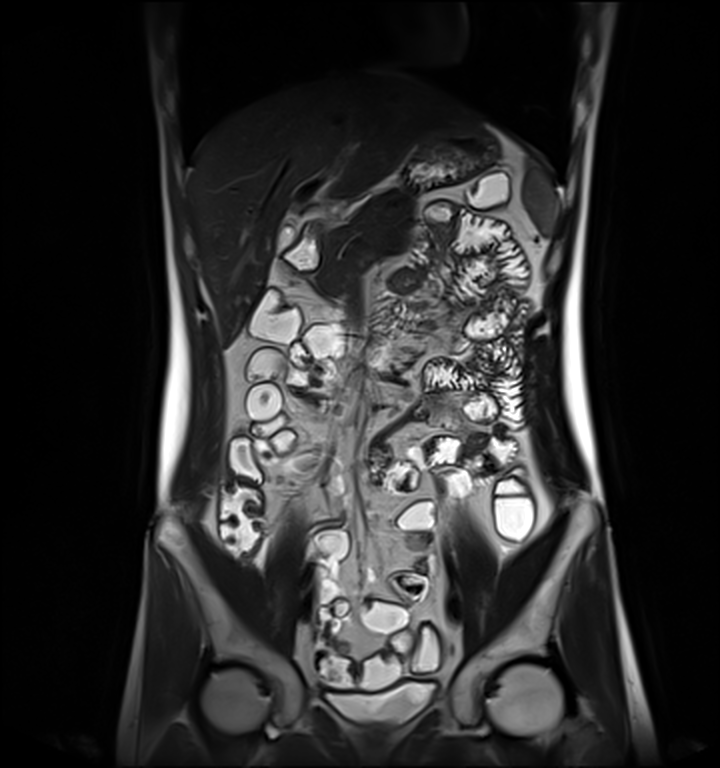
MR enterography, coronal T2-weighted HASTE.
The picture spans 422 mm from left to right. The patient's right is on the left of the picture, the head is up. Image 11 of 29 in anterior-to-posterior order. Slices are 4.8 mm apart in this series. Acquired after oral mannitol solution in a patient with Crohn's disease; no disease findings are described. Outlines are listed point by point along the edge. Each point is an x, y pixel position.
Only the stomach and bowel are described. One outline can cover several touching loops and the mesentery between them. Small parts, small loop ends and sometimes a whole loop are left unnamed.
This slice shows the stomach, the duodenum on the right side, the small intestine (jejunum and ileum) on both sides, the cecum on the right side, the ascending colon on the right side, the transverse colon on the left side, the descending colon on the left side and the sigmoid colon on the left side.
The stomach occupies outline 470,128 485,128 497,138 501,157 493,167 459,185 419,195 404,187 400,172 414,152.
The duodenum occupies outline 302,228 311,230 319,240 323,256 319,269 311,275 296,275 278,259 280,252 298,237.
The small intestine (jejunum and ileum) appears in 4 parts: outline 316,322 343,324 365,342 365,347 339,360 341,377 325,413 285,392 289,423 299,434 295,453 313,452 319,460 317,473 296,475 286,471 281,463 262,467 248,435 244,411 248,389 244,377 246,360 256,348 273,346 285,350; outline 334,520 343,522 351,536 351,549 337,574 337,585 349,600 351,609 337,639 347,644 349,655 354,660 361,660 386,645 385,635 372,633 360,623 364,598 373,596 395,600 396,596 386,581 388,576 411,568 420,556 428,552 433,552 437,558 437,569 431,578 427,597 409,608 409,631 413,632 417,626 417,639 411,653 405,654 403,675 387,689 375,693 332,689 322,683 314,669 318,580 306,553 306,544 314,526 331,524; outline 436,198 447,198 505,220 525,250 531,268 525,290 531,309 523,342 527,425 515,434 519,453 511,467 488,479 463,501 440,497 429,473 421,476 415,491 394,495 374,487 366,469 366,458 374,444 387,444 391,453 401,458 410,444 434,433 431,427 408,417 410,408 422,397 420,370 430,358 450,353 470,313 469,309 448,311 440,305 429,312 425,329 419,335 400,331 391,339 382,339 370,327 378,298 388,289 386,278 398,269 400,258 430,233 422,227 422,210, minus the area inside outline 450,392 457,392 463,396 459,413 446,405 442,399 444,394 and outline 464,420 467,420 468,422 471,422 475,427 472,427 471,429 468,429 464,425; outline 424,498 437,504 437,523 431,545 425,551 416,551 408,547 406,534 396,527 394,520 408,504.
Cecum: outline 220,488 259,504 257,517 265,539 253,561 232,557 216,535 214,512.
The ascending colon appears in 2 parts: outline 238,430 243,430 251,438 255,459 265,474 263,503 242,499 227,487 218,489 224,473 228,440; outline 268,286 279,288 303,310 303,329 291,345 266,343 246,335 248,316.
Transverse colon: outline 492,170 505,170 509,174 509,203 491,211 476,211 464,201 462,192 476,178.
The descending colon occupies outline 516,464 525,466 531,491 515,495 496,491 496,480.
The sigmoid colon appears in 2 parts: outline 422,620 431,620 441,630 445,659 437,673 414,675 408,671 408,656 416,645 418,624; outline 494,484 495,491 500,494 515,496 533,492 537,500 537,521 533,531 525,541 507,551 502,549 502,540 496,535 492,523 490,502.